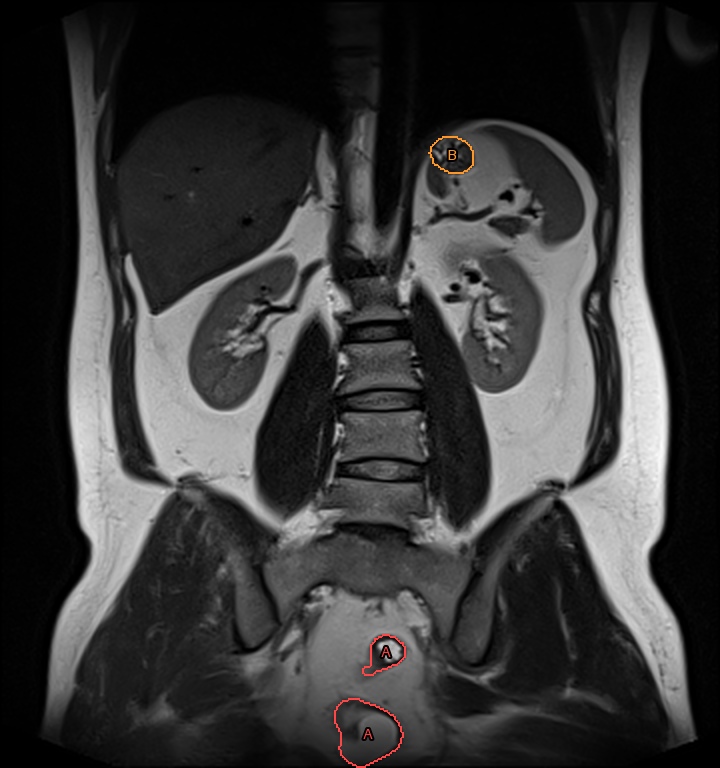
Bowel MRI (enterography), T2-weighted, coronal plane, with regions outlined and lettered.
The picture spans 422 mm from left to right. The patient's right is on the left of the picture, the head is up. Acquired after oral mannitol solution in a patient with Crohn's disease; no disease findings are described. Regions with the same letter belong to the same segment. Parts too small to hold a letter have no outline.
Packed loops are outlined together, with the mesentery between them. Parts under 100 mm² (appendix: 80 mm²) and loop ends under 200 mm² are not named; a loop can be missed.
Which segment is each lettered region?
A: rectum
B: stomach